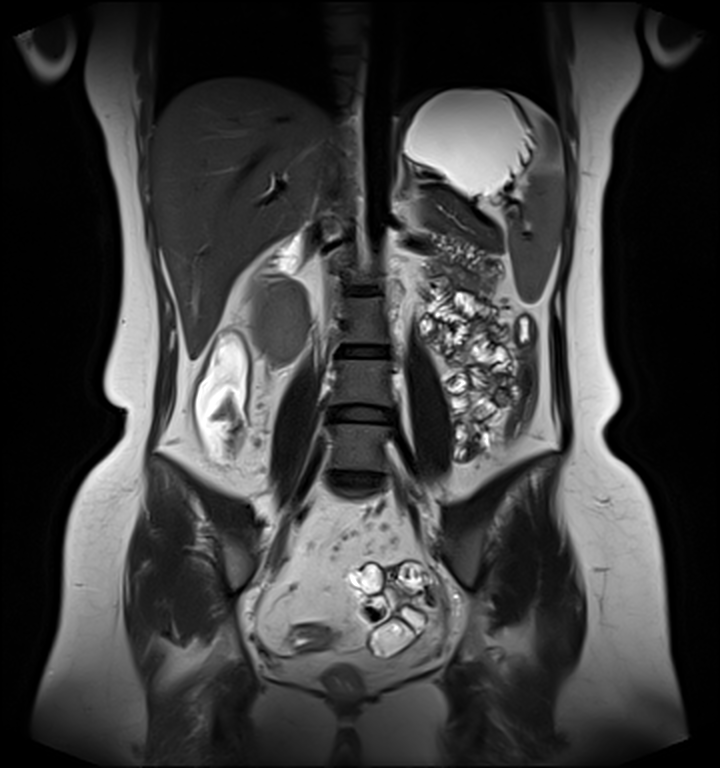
Magnetic resonance enterography at 3 T, coronal T2 HASTE.
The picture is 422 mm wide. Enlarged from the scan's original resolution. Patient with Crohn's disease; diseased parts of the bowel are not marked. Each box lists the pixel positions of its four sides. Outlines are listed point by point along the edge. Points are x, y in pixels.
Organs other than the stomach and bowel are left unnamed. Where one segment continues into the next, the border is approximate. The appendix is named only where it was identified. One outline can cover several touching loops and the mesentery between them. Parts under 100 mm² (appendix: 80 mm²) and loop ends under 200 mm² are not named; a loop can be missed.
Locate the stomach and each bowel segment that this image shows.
The stomach is seen at box left=398, top=86, right=539, bottom=203.
The duodenum occupies outline (294, 232) (301, 232) (301, 255) (305, 265) (273, 285) (261, 279) (256, 281) (252, 270).
The jejunum/ileum appears in 2 parts: box left=344, top=560, right=437, bottom=657; box left=414, top=234, right=519, bottom=463.
Ascending colon: box left=192, top=360, right=253, bottom=471.
Transverse colon: box left=204, top=326, right=253, bottom=363.
Descending colon: outline (520, 312) (531, 314) (537, 322) (537, 405) (521, 435) (511, 445) (506, 445) (506, 418) (520, 397) (520, 348) (512, 337) (512, 326).
The sigmoid colon lies at box left=286, top=622, right=339, bottom=653.
Rectum: box left=318, top=664, right=365, bottom=697.